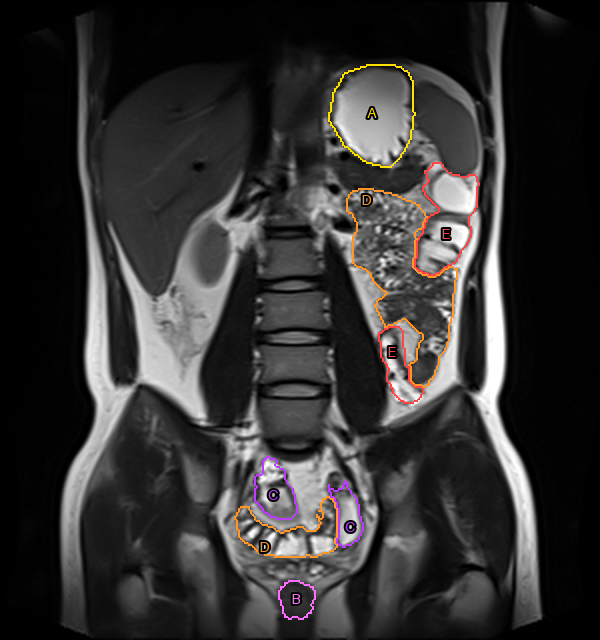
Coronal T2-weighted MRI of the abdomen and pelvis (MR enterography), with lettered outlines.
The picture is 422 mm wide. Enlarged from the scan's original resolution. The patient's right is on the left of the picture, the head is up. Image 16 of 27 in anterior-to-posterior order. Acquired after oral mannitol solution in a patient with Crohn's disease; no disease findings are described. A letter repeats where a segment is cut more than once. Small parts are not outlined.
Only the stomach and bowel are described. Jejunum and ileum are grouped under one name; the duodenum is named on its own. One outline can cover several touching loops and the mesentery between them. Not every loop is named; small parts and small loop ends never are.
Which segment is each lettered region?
A: stomach
B: rectum
C: sigmoid colon
D: small intestine
E: descending colon